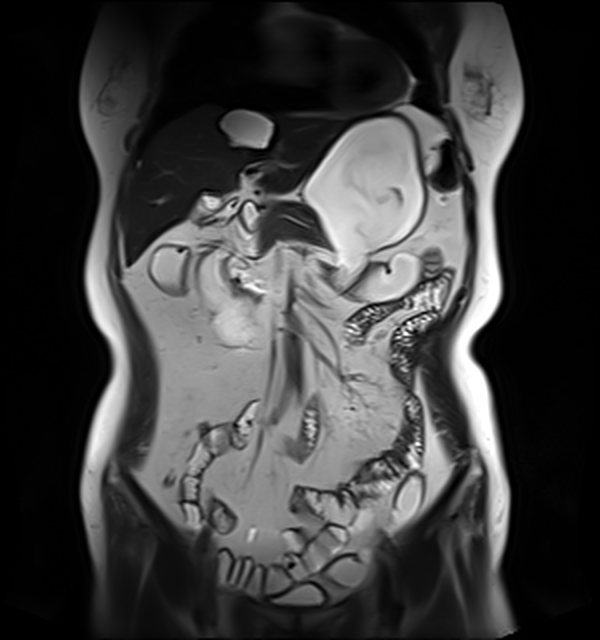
Magnetic resonance enterography at 3 T, coronal T2 HASTE.
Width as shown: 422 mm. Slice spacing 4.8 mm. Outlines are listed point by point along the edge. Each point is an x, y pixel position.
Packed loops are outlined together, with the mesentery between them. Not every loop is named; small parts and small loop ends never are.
Seen on this image: the stomach on both sides of the midline, the duodenum to the right of the midline, the small intestine (jejunum and ileum) on both sides of the midline, the appendix to the right of the midline, the transverse colon on both sides of the midline and the sigmoid colon to the left of the midline.
Stomach, 2 separate parts: outline 218,242 231,242 235,246 235,255 227,262 227,277 240,294 253,302 253,325 247,345 239,349 226,349 214,335 214,316 204,307 196,287 196,260; outline 388,112 409,118 419,134 421,165 425,166 423,177 427,182 423,215 403,241 373,254 369,271 361,281 336,293 328,285 328,270 336,256 328,249 320,220 300,199 300,190 340,132 358,120.
Duodenum: outline 244,200 253,200 261,208 261,217 255,231 246,231 238,221 238,208.
The small intestine (jejunum and ileum) lies in 3 separate regions: outline 250,400 259,400 261,409 253,422 247,445 243,449 230,447 216,457 203,472 199,492 199,503 204,508 208,498 212,496 225,502 237,516 237,525 225,535 216,533 211,527 190,531 184,523 178,503 178,488 180,478 186,471 186,462 198,441 196,428 200,422 207,422 210,426 233,422; outline 428,248 437,248 443,256 443,265 451,268 455,275 439,317 419,338 415,348 413,389 417,390 415,397 423,404 425,467 419,473 408,471 397,480 393,489 373,502 369,523 361,531 351,534 343,549 323,571 296,581 283,593 248,593 241,587 222,583 216,573 216,552 220,548 229,548 234,556 251,556 258,564 269,566 286,551 280,537 284,528 303,528 308,536 313,536 324,525 324,520 317,515 294,515 288,509 294,486 335,490 354,477 364,460 379,456 394,441 404,419 402,408 406,390 388,369 390,336 410,312 398,309 376,323 361,345 346,343 342,324 350,314 366,304 389,304 407,296 422,277 422,254; outline 310,398 317,398 319,402 319,435 309,457 298,463 288,455 286,446 298,437 302,410.
The appendix is seen at outline 170,472 177,476 177,481 169,489 164,489 160,485 160,480.
The transverse colon appears in 5 parts: outline 164,242 181,242 191,250 185,276 187,291 183,295 164,293 148,277 150,256 154,248; outline 232,198 239,198 237,200 239,202 239,207 233,215 226,215 225,217 218,219 213,225 208,225 207,227 198,227 196,225 196,220 198,218 207,216 208,214 219,210; outline 228,268 239,268 243,277 259,288 259,293 250,293 249,297 240,293 236,284 228,277; outline 398,250 413,252 421,258 421,277 407,295 389,303 364,303 340,295 368,275 374,260 387,260; outline 444,140 451,142 451,153 459,172 459,185 455,191 438,193 432,189 428,178 442,157.
The sigmoid colon lies in 2 separate regions: outline 364,548 371,550 371,559 359,585 342,587 326,579 324,568 336,556 346,552 357,554; outline 408,472 425,474 425,497 419,509 401,524 401,529 395,535 390,535 388,520 392,517 392,498 396,486.